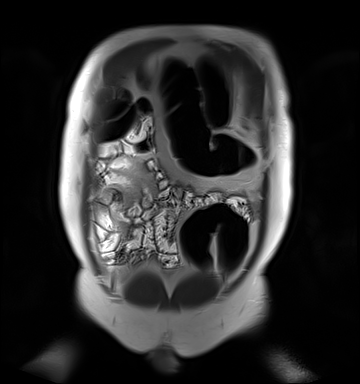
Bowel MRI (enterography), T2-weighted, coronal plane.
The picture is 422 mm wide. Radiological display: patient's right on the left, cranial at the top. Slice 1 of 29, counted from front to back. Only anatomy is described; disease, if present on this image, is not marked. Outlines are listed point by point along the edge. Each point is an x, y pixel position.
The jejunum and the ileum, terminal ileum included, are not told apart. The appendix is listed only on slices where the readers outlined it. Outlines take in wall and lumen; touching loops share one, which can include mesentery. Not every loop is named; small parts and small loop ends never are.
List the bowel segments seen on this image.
Seen on this image: the stomach on the left side, the small bowel on both sides, the transverse colon on both sides and the sigmoid colon.
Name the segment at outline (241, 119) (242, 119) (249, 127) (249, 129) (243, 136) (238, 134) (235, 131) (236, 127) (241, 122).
Transverse colon.
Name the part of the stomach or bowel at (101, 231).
Small bowel.
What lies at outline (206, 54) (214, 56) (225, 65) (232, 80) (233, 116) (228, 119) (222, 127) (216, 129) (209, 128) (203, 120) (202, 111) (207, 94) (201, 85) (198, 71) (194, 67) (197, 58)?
Stomach.
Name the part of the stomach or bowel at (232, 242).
Sigmoid colon.